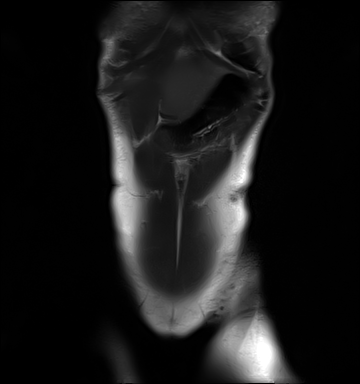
Magnetic resonance enterography at 3 T, coronal T2 HASTE: 5 slices, ordered from front to back.
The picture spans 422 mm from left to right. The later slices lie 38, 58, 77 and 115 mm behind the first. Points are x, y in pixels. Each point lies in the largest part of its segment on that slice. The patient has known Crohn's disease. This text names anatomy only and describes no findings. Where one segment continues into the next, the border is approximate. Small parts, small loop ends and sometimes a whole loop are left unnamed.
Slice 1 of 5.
Stomach (211, 125).
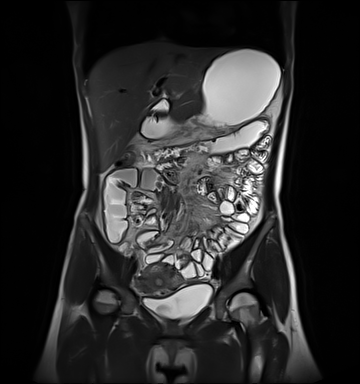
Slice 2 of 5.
Stomach (238, 86), duodenum (163, 106), small intestine (jejunum and ileum) (244, 217), transverse colon (247, 135), sigmoid colon (114, 195).
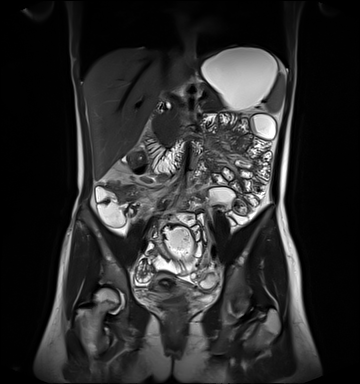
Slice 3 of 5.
Stomach (243, 77), duodenum (167, 160), small intestine (jejunum and ileum) (240, 219), cecum (115, 216), ascending colon (104, 194), descending colon (264, 125), sigmoid colon (179, 241).
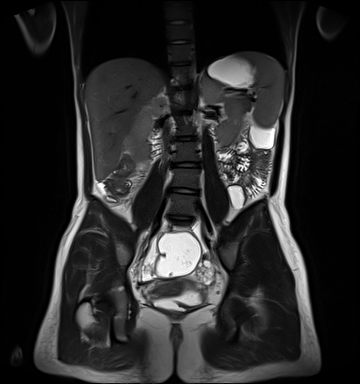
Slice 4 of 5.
Stomach (238, 73), duodenum (155, 139), small intestine (jejunum and ileum) (259, 181), ascending colon (117, 187), descending colon (260, 138), sigmoid colon (183, 247), rectum (190, 296).
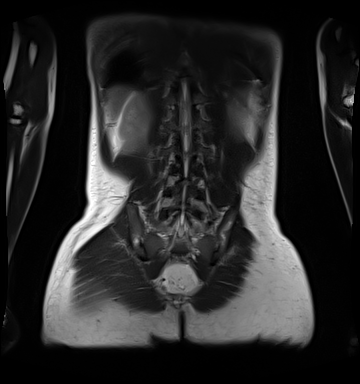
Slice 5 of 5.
Rectum (177, 278).
Course from stomach to rectum: stomach on slices 1, 2, 3 and 4; duodenum on slices 2, 3 and 4; small intestine (jejunum and ileum) on slices 2, 3 and 4; cecum on slice 3; ascending colon on slices 3 and 4; transverse colon on slice 2; descending colon on slices 3 and 4; sigmoid colon on slices 2, 3 and 4; rectum on slices 4 and 5.